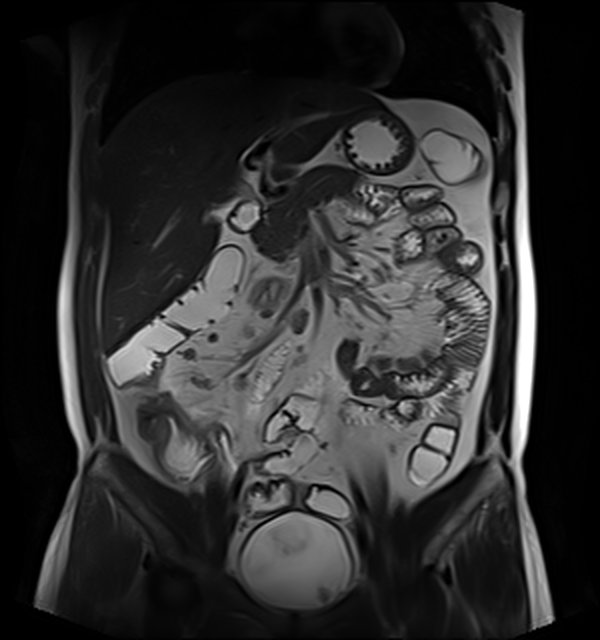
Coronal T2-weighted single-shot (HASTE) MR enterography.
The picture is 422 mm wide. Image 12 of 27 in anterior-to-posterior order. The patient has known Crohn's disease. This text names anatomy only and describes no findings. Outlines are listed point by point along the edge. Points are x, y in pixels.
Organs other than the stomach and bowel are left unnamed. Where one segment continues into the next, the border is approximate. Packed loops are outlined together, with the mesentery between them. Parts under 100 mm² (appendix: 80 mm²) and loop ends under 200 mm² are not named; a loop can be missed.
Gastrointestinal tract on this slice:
- Stomach: outline 378,106 385,106 399,116 415,140 411,161 391,175 374,175 354,167 346,159 342,145 342,132 346,126
- Duodenum: outline 246,198 257,198 263,204 263,215 249,233 236,233 228,227 226,218 230,210; outline 262,278 279,278 283,289 273,305 254,307 250,303 250,292 254,284
- Jejunum/ileum: outline 156,374 159,374 159,387 169,390 187,415 203,426 215,450 215,463 204,469 195,481 174,481 164,475 156,463 154,440 168,424 165,419 154,423 155,411 136,407 136,386 132,385 141,384; outline 284,342 291,344 291,353 283,368 283,375 263,403 254,407 248,403 246,396 234,382 240,374 253,370 276,346; outline 306,384 315,384 319,390 321,417 317,437 321,440 321,449 291,476 295,484 295,501 289,507 261,519 250,519 244,509 244,490 260,479 252,469 252,460 284,445 262,441 264,422 288,394; outline 360,182 398,188 410,184 439,186 443,190 443,201 457,216 455,225 466,240 479,244 483,252 483,265 475,274 475,281 491,302 487,345 471,391 460,395 457,405 445,415 429,421 414,421 399,431 383,423 352,427 340,419 340,404 352,394 348,382 338,371 334,354 344,338 359,342 358,366 363,366 372,356 389,356 397,360 419,358 424,350 437,354 444,343 444,330 438,323 438,312 444,304 434,295 430,284 440,270 431,259 401,267 394,263 396,238 410,227 405,211 371,227 362,227 346,219 352,190, minus the area inside outline 364,398 385,398 386,400 389,400 389,403 387,405 376,405 375,403 364,401
- Appendix: outline 134,408 141,408 146,412 155,412 155,415 151,418 152,426 154,424 159,424 162,420 165,420 165,425 153,437 150,437 149,439 142,437 138,431 138,422 140,421 142,414 138,413; outline 210,424 223,424 229,432 231,451 239,464 235,469 222,459
- Cecum: outline 114,350 123,350 129,354 149,377 141,383 132,383 121,389 114,387 106,371 106,356
- Ascending colon: outline 226,242 237,244 245,252 245,271 239,278 239,291 233,298 231,309 219,321 194,333 176,347 165,358 163,369 150,375 129,353 118,348 187,288 192,278 204,271 212,254
- Transverse colon: outline 432,128 441,128 465,139 460,139 445,155 428,165 418,144 420,138
- Descending colon: outline 456,406 461,414 463,429 459,432 461,443 457,446 455,455 442,455 429,445 418,443 422,430 430,422 445,416; outline 460,140 469,140 479,148 483,154 485,171 473,181 446,185 432,173 430,166 438,158 445,156
- Sigmoid colon: outline 310,484 327,484 339,490 351,502 351,517 336,521 310,511 302,503 302,496; outline 416,444 425,444 442,456 453,456 449,469 427,487 414,485 406,475 408,452